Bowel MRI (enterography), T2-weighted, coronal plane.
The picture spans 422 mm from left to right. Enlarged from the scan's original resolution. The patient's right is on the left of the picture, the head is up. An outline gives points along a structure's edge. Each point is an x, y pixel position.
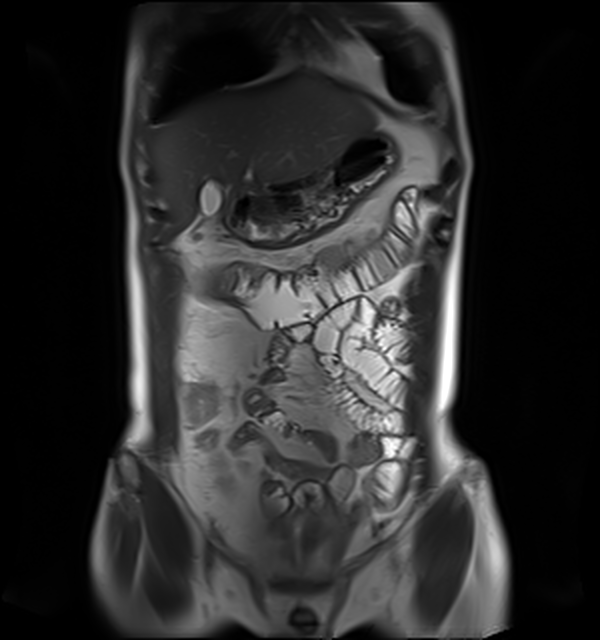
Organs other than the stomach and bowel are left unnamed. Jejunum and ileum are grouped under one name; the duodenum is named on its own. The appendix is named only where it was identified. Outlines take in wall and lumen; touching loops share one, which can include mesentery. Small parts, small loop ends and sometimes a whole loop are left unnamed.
This slice shows the stomach on both sides of the midline, the small intestine on both sides of the midline, the transverse colon on both sides of the midline and the sigmoid colon to the left of the midline.
{"stomach": "outline 368,132 389,134 397,146 399,161 383,183 353,206 341,225 283,249 252,247 224,227 220,206 234,186 256,176 325,168 348,142", "small intestine": "outline 202,382 215,384 221,409 207,421 198,423 188,413 188,398 194,386; outline 360,294 374,302 386,296 397,296 407,308 405,331 411,357 409,363 391,364 409,382 405,400 405,443 395,457 380,457 357,470 357,483 347,503 321,513 290,511 283,517 268,517 260,507 262,482 273,478 291,490 300,478 288,477 270,467 264,459 266,452 260,451 253,441 235,453 228,449 228,440 236,428 252,419 244,411 242,396 248,388 258,385 258,376 268,367 266,352 274,335 270,330 321,316, excluding the area inside outline 298,344 307,344 311,348 315,361 329,378 327,393 331,403 357,430 347,446 349,461 329,469 280,455 272,449 272,442 262,429 262,426 271,428 284,438 299,436 319,448 328,462 338,459 338,440 331,433 302,429 299,423 288,419 284,410 262,389 262,386 286,381 288,356 and outline 346,372 355,374 359,378 359,381 374,396 377,396 389,406 389,409 387,411 382,411 381,409 370,405 365,399 362,399 358,395 358,392 346,383 346,380 344,379", "transverse colon": "outline 410,184 420,188 437,186 439,199 419,206 419,231 413,240 411,257 385,283 362,291 321,315 269,331 252,329 249,319 208,293 210,280 222,264 243,260 295,272 330,244 361,238 368,232 379,232 388,219 392,200", "sigmoid colon": "outline 386,458 405,460 411,468 405,497 395,511 376,509 374,500 364,489 364,478 378,462"}